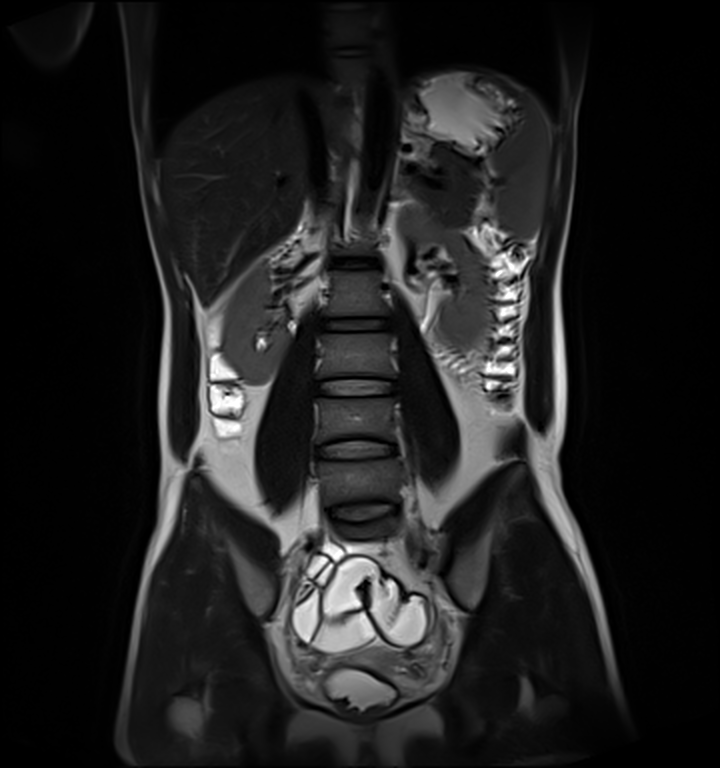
Bowel MRI (enterography), T2-weighted, coronal plane.
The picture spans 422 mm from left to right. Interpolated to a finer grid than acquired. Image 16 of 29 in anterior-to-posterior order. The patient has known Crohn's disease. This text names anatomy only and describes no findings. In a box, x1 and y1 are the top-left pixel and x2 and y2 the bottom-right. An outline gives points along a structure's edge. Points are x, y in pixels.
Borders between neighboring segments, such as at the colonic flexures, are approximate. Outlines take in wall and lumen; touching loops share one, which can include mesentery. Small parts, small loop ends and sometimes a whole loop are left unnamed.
Seen on this image: the stomach on the left side, the small intestine (jejunum and ileum), the ascending colon on the right side, the descending colon on the left side, the sigmoid colon and the rectum.
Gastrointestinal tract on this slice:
- Stomach: box x1=402 y1=68 x2=521 y2=159
- Small intestine (jejunum and ileum): outline 322,538 351,546 351,553 333,566 317,590 321,621 330,628 341,628 352,616 365,612 377,636 367,645 339,655 318,651 300,641 290,625 294,590 308,556
- Ascending colon: box x1=206 y1=318 x2=247 y2=439
- Descending colon: outline 484,220 507,232 510,242 523,244 529,252 517,304 521,310 517,332 519,385 509,411 490,401 482,389 486,379 484,366 494,357 496,345 496,340 490,339 492,328 498,325 494,314 502,303 498,299 500,286 490,277 490,264 470,239 470,230
- Sigmoid colon: box x1=362 y1=564 x2=435 y2=649
- Rectum: outline 348,554 367,554 379,563 361,582 361,611 343,623 330,623 320,613 320,592 334,566; box x1=322 y1=648 x2=399 y2=713